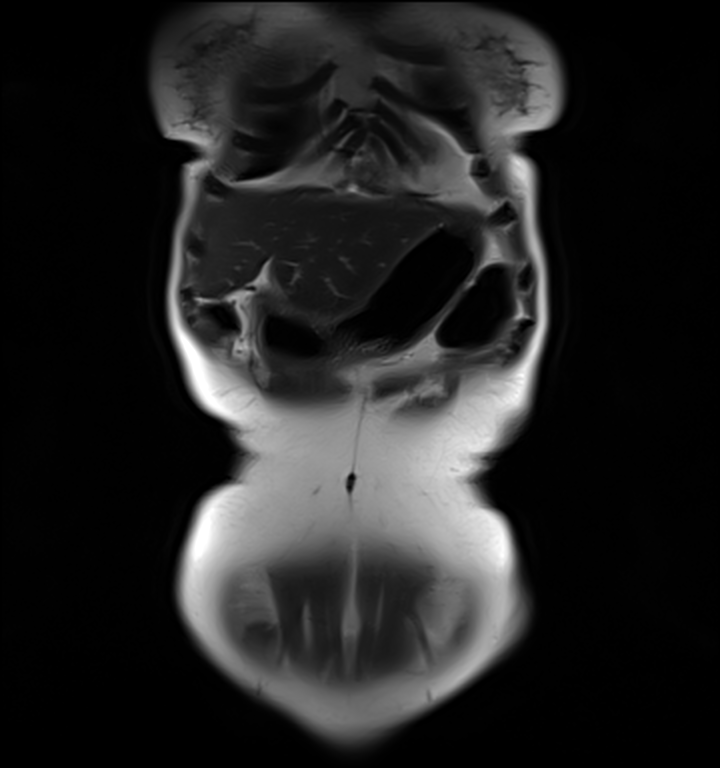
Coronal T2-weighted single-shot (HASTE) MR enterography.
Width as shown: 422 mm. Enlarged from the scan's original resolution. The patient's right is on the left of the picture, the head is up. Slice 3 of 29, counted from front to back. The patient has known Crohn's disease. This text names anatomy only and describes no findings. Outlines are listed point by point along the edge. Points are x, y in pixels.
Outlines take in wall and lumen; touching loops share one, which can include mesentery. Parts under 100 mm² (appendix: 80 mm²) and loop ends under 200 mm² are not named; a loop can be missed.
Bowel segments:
- Stomach: outline (456, 218) (483, 222) (489, 247) (445, 315) (407, 353) (345, 367) (274, 367) (266, 363) (254, 327) (254, 314) (264, 302) (273, 302) (288, 318) (303, 318) (328, 328) (337, 326) (376, 293) (412, 246)
- Transverse colon: outline (208, 304) (229, 304) (237, 312) (241, 331) (226, 331) (206, 321) (200, 315) (200, 308); outline (500, 260) (511, 262) (519, 270) (519, 285) (515, 299) (511, 298) (515, 303) (507, 312) (503, 331) (480, 339) (465, 351) (442, 345) (434, 337) (438, 320) (450, 311) (462, 288) (486, 264)